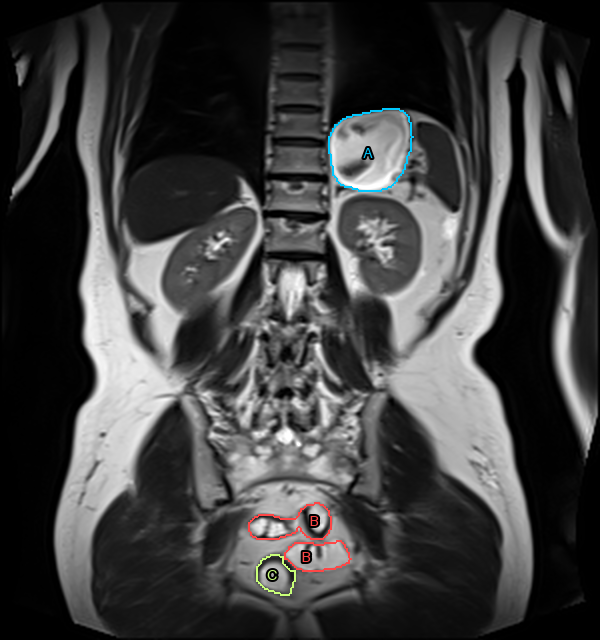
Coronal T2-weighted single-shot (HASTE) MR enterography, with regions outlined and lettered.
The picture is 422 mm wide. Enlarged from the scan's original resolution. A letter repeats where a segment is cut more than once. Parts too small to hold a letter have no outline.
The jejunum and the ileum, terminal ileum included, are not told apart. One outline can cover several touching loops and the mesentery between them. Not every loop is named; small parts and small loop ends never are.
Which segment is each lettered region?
A: stomach
B: sigmoid colon
C: rectum